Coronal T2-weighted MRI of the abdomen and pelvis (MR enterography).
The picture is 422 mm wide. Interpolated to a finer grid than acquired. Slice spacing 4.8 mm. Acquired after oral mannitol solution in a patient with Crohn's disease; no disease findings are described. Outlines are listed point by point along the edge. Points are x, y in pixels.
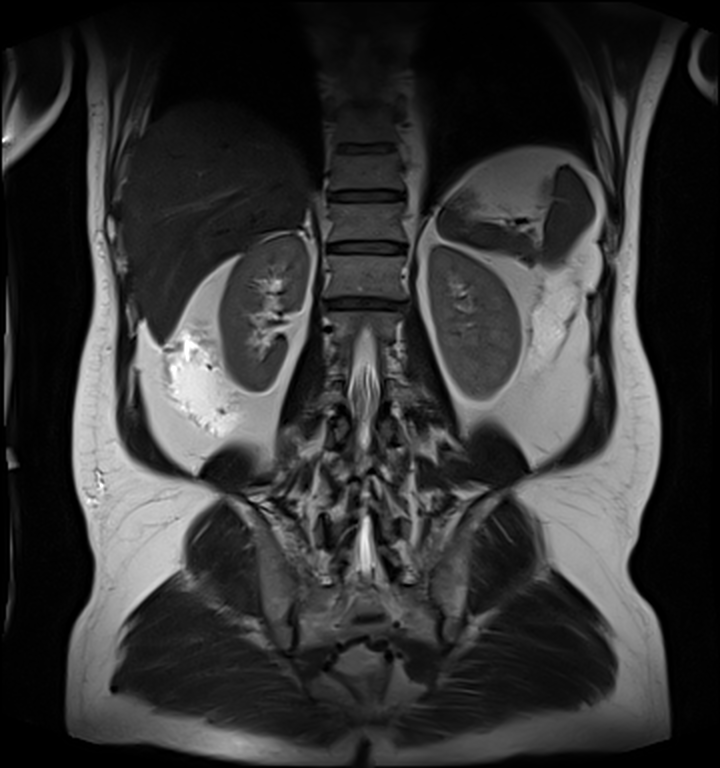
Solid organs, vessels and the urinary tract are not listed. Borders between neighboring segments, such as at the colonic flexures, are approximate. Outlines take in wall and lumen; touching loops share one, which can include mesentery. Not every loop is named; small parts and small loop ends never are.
The slice passes through the ascending colon to the right of the midline and the descending colon to the left of the midline.
Ascending colon: outline 184,328 199,332 217,348 233,382 237,415 223,435 200,427 170,399 162,354.
The descending colon lies at outline 562,268 569,268 579,282 577,311 555,359 532,371 524,363 530,308 538,297 542,278.